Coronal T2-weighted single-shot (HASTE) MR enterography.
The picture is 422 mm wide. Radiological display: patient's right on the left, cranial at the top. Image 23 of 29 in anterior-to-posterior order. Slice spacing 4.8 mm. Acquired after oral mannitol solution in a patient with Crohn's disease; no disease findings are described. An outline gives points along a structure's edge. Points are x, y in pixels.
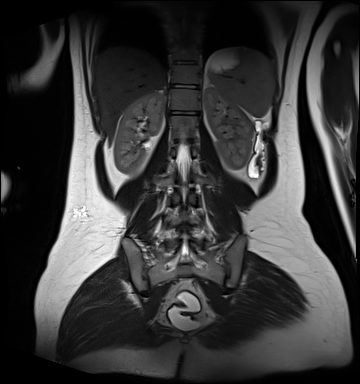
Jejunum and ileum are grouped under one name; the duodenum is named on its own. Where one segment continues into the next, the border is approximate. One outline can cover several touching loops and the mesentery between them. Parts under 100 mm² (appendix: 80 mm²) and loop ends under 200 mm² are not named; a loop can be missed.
This slice shows the stomach, the descending colon to the left of the midline, the sigmoid colon and the rectum.
{"stomach": "outline (223, 48) (230, 48) (232, 50) (239, 60) (238, 64) (222, 73) (206, 71) (205, 63) (208, 57) (213, 52)", "descending colon": "outline (253, 119) (259, 119) (265, 122) (265, 126) (262, 130) (262, 140) (264, 143) (265, 154) (262, 163) (263, 170) (260, 176) (256, 179) (249, 178) (246, 173) (247, 164) (253, 153) (256, 134)", "sigmoid colon": "outline (183, 289) (187, 289) (193, 293) (184, 301) (176, 301) (175, 295)", "rectum": "outline (192, 294) (195, 294) (201, 302) (201, 310) (194, 315) (200, 325) (191, 331) (181, 331) (170, 324) (166, 316) (166, 310) (174, 302) (184, 302)"}